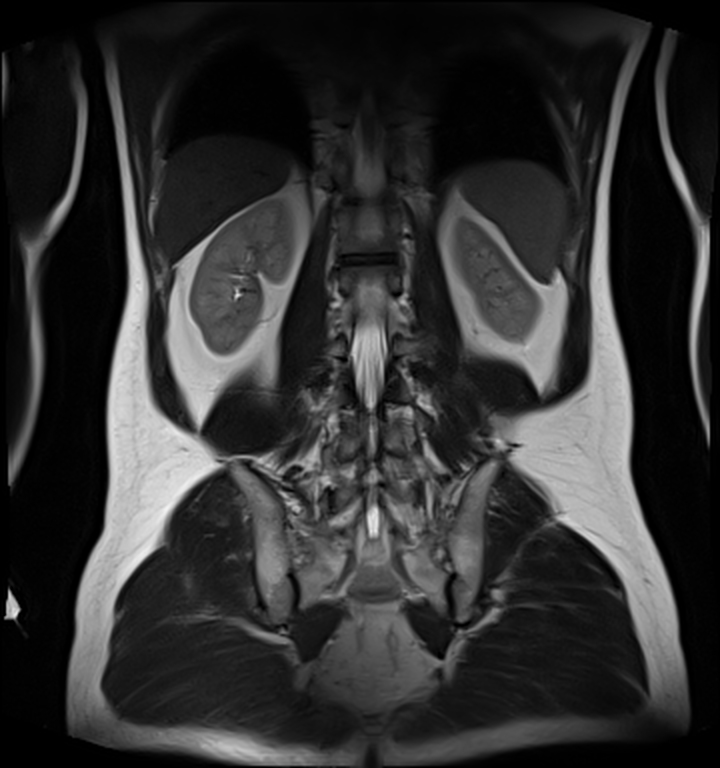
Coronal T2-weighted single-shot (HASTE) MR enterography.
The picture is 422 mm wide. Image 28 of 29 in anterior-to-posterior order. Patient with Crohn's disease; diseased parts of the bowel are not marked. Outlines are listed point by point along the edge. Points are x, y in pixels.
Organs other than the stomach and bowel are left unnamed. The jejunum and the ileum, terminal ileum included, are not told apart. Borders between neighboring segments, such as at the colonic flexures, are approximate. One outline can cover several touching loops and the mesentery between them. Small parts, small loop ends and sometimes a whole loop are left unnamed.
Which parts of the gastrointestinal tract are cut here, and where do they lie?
This image shows no part of the stomach, small intestine, colon or rectum.